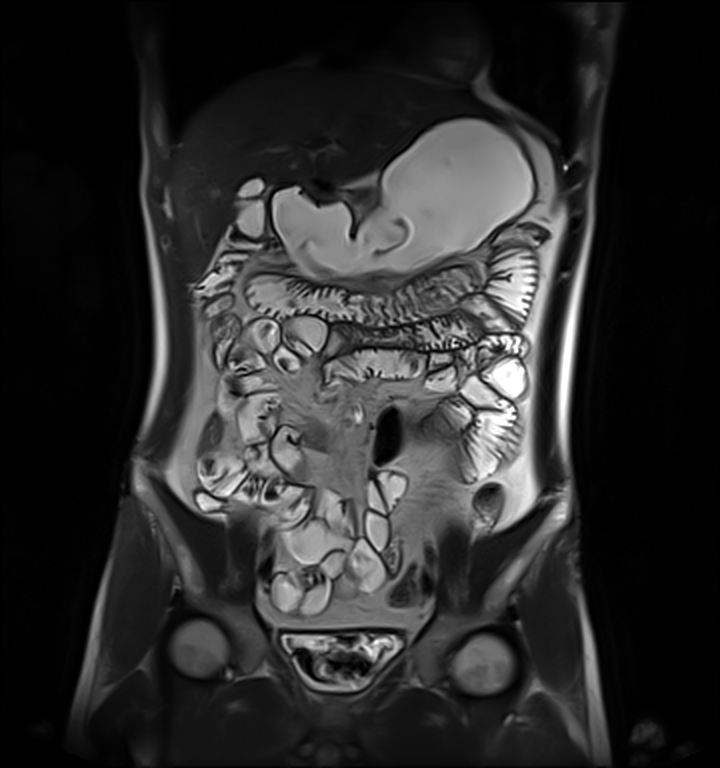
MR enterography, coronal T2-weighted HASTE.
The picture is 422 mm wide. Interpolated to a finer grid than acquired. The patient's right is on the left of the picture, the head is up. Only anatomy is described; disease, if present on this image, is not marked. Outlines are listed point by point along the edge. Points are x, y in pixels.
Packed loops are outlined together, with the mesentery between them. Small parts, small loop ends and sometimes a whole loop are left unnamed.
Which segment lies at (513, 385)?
Small intestine.
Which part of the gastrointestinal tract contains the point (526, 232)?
Transverse colon.
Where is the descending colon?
Outline (488, 482) (503, 486) (505, 507) (497, 525) (486, 531) (476, 529) (474, 525) (472, 498) (476, 490).
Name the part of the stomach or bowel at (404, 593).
Sigmoid colon.
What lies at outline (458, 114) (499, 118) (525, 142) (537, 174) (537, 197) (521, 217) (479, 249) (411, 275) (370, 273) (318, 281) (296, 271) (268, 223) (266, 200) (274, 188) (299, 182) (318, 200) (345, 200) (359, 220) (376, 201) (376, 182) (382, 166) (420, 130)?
Stomach.
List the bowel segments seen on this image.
The slice passes through the stomach on both sides of the midline, the small intestine on both sides of the midline, the ascending colon to the right of the midline, the transverse colon to the left of the midline, the descending colon to the left of the midline and the sigmoid colon.